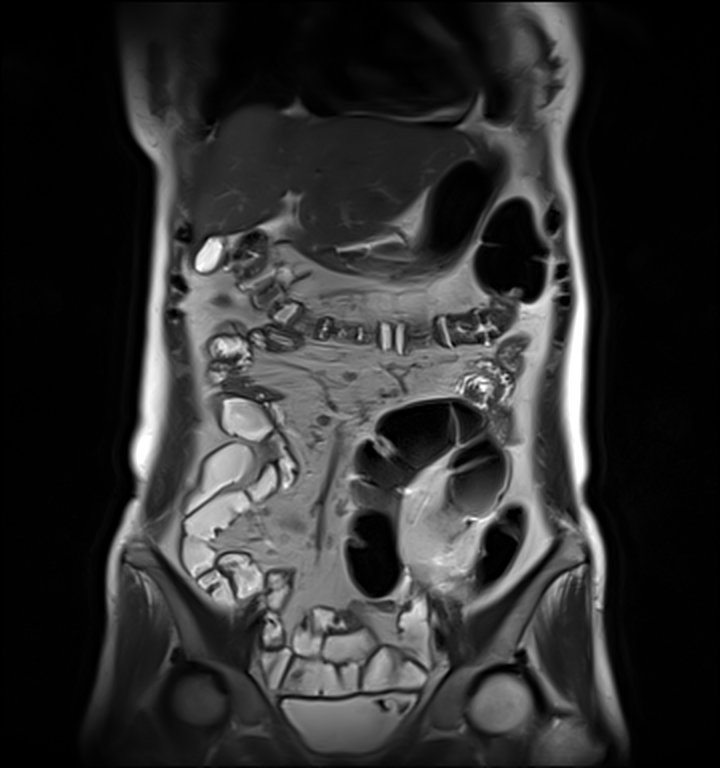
Magnetic resonance enterography at 3 T, coronal T2 HASTE.
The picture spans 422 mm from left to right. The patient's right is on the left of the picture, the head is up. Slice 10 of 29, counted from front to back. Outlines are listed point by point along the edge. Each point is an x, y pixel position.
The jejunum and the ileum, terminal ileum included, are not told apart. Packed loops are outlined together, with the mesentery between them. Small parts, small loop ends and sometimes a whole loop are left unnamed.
{"stomach": "outline (482, 148) (501, 148) (507, 156) (509, 173) (497, 199) (477, 224) (471, 243) (445, 271) (388, 281) (373, 275) (334, 271) (304, 257) (304, 244) (312, 248) (343, 248) (363, 242) (384, 228) (397, 228) (415, 242) (434, 178) (454, 160)", "small intestine (jejunum and ileum)": "outline (268, 312) (331, 339) (253, 352) (245, 373) (283, 396) (281, 429) (299, 475) (213, 547) (249, 552) (262, 570) (293, 570) (281, 610) (288, 638) (318, 604) (357, 604) (379, 641) (395, 644) (398, 612) (376, 604) (409, 570) (433, 610) (435, 667) (415, 691) (268, 689) (258, 606) (214, 603) (178, 559) (182, 500) (202, 458) (230, 439) (216, 423) (204, 344) (222, 322) (253, 328); outline (514, 334) (529, 336) (523, 373) (507, 400) (515, 418) (517, 441) (500, 445) (484, 429) (488, 416) (473, 403) (458, 399) (454, 384) (476, 360) (491, 358) (498, 344)", "transverse colon": "outline (512, 196) (521, 196) (531, 204) (535, 227) (549, 248) (549, 257) (543, 293) (537, 301) (521, 304) (519, 319) (495, 343) (474, 341) (444, 347) (432, 337) (429, 345) (408, 347) (405, 353) (396, 355) (389, 349) (378, 349) (377, 345) (340, 343) (331, 337) (316, 339) (303, 329) (272, 319) (269, 309) (254, 309) (238, 291) (236, 278) (228, 269) (228, 254) (234, 242) (250, 230) (263, 230) (271, 238) (269, 259) (278, 266) (287, 266) (293, 274) (283, 292) (285, 299) (305, 306) (308, 314) (320, 320) (335, 318) (368, 328) (377, 328) (382, 322) (392, 328) (398, 322) (405, 322) (410, 328) (418, 324) (431, 326) (440, 314) (483, 312) (490, 305) (492, 294) (484, 291) (472, 275) (472, 256) (488, 216) (500, 202)", "descending colon": "outline (510, 502) (525, 506) (527, 523) (500, 523) (494, 519) (494, 508)", "sigmoid colon": "outline (424, 400) (473, 404) (487, 416) (479, 437) (503, 448) (513, 464) (513, 477) (501, 503) (489, 515) (453, 536) (455, 543) (447, 558) (449, 573) (461, 578) (472, 567) (482, 532) (492, 518) (500, 524) (527, 524) (525, 541) (509, 573) (491, 591) (467, 603) (454, 601) (434, 583) (438, 544) (442, 536) (450, 533) (440, 525) (438, 512) (444, 505) (453, 449) (424, 467) (403, 488) (397, 510) (403, 573) (395, 591) (379, 599) (366, 597) (348, 575) (344, 546) (350, 537) (350, 518) (356, 511) (348, 474) (354, 469) (356, 448) (364, 440) (376, 437) (376, 422) (386, 412)"}